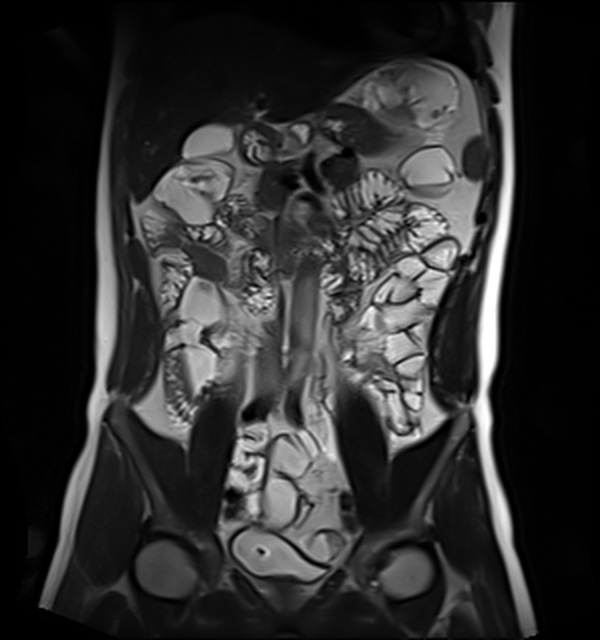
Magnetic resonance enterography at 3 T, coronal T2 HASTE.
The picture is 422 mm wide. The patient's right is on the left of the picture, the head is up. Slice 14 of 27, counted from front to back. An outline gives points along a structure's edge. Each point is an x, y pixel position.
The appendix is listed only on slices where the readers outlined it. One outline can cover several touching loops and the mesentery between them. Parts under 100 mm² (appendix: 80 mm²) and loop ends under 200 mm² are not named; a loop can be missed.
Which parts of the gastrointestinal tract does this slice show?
The slice passes through the stomach on both sides, the duodenum, the small intestine (jejunum and ileum) on both sides, the cecum on the right side, the ascending colon on the right side, the transverse colon on the left side, the descending colon on the left side and the sigmoid colon.
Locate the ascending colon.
Outline (198, 158) (221, 158) (235, 170) (231, 191) (225, 199) (213, 204) (215, 217) (207, 225) (188, 223) (150, 199) (152, 186) (166, 170); outline (194, 276) (205, 276) (219, 286) (225, 308) (225, 325) (214, 325) (203, 334) (207, 345) (201, 341) (182, 343) (164, 353) (164, 332) (178, 321) (180, 294).
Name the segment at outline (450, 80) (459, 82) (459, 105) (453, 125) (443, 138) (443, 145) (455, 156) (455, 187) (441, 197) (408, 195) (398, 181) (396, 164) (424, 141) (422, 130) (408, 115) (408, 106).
Descending colon.
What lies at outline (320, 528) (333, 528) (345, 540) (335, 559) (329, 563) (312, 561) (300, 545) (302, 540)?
Sigmoid colon.
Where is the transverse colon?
Outline (418, 60) (441, 64) (457, 79) (450, 79) (412, 101) (407, 106) (407, 115) (392, 115) (381, 105) (377, 109) (364, 107) (362, 86) (366, 80) (377, 80) (380, 70) (399, 70).
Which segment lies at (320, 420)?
Small intestine (jejunum and ileum).
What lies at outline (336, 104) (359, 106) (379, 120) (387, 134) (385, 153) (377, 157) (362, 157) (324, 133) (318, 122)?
Stomach.